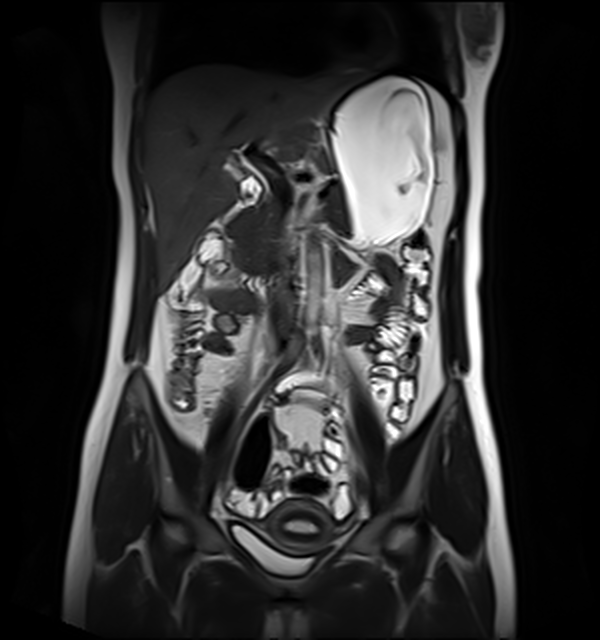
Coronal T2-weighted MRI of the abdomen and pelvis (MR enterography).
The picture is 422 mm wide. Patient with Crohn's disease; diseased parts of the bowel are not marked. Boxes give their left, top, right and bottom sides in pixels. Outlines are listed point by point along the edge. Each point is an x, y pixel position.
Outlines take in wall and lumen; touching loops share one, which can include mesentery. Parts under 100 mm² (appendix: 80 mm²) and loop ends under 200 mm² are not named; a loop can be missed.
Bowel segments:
- Stomach: box left=326, top=74, right=437, bottom=251
- Duodenum: outline (208, 228) (217, 228) (223, 234) (225, 257) (238, 270) (248, 274) (269, 274) (281, 272) (287, 262) (293, 266) (295, 273) (284, 273) (281, 283) (273, 288) (267, 301) (262, 301) (233, 277) (214, 275) (198, 255) (196, 242); outline (248, 172) (253, 172) (263, 182) (263, 197) (255, 207) (233, 217) (226, 217) (226, 210) (238, 197) (238, 182)
- Jejunum/ileum: box left=202, top=286, right=263, bottom=357; outline (294, 370) (311, 370) (323, 374) (323, 389) (330, 396) (335, 394) (341, 400) (345, 412) (345, 425) (341, 434) (343, 461) (339, 469) (329, 475) (304, 473) (301, 469) (296, 469) (287, 484) (289, 497) (276, 505) (263, 519) (238, 517) (230, 513) (222, 503) (226, 492) (234, 484) (240, 490) (269, 488) (268, 474) (272, 464) (294, 465) (288, 450) (276, 447) (274, 428) (287, 436) (288, 450) (307, 448) (310, 452) (319, 452) (322, 449) (322, 428) (326, 418) (316, 407) (316, 402) (322, 397) (319, 391) (307, 387) (294, 389) (289, 403) (273, 408) (273, 419) (262, 409) (264, 396) (270, 388); box left=330, top=248, right=357, bottom=287; outline (374, 254) (389, 254) (401, 264) (401, 273) (409, 288) (409, 311) (417, 324) (415, 333) (399, 350) (399, 377) (395, 382) (395, 399) (389, 405) (380, 405) (370, 395) (370, 358) (362, 346) (346, 345) (344, 341) (344, 330) (350, 324) (371, 326) (374, 323) (370, 315) (372, 298) (348, 297) (350, 290) (372, 267)
- Cecum: box left=168, top=402, right=195, bottom=413
- Ascending colon: box left=166, top=252, right=205, bottom=401
- Transverse colon: outline (416, 332) (421, 334) (421, 345) (419, 346) (419, 351) (413, 355) (404, 353) (408, 349) (410, 338)
- Descending colon: box left=396, top=354, right=419, bottom=393; outline (416, 228) (425, 230) (433, 252) (431, 285) (425, 294) (429, 298) (431, 311) (423, 333) (416, 331) (418, 324) (410, 311) (410, 286) (404, 279) (400, 257) (400, 246) (404, 238)
- Sigmoid colon: box left=232, top=414, right=273, bottom=489; box left=290, top=474, right=331, bottom=495; box left=330, top=482, right=355, bottom=521; box left=386, top=394, right=417, bottom=439